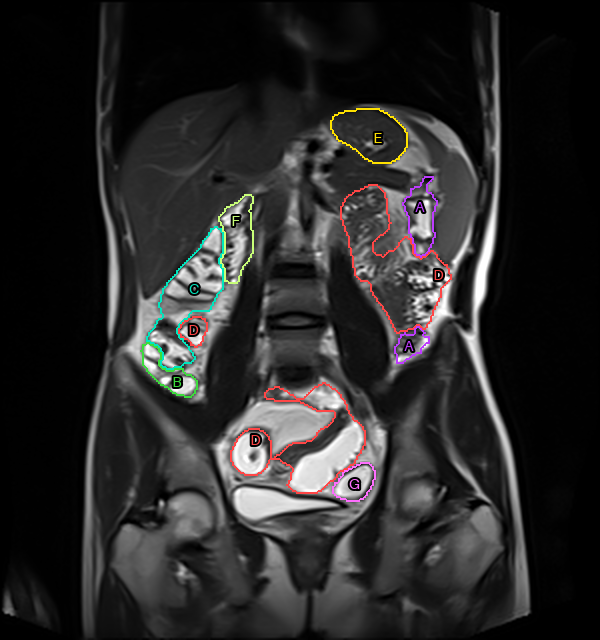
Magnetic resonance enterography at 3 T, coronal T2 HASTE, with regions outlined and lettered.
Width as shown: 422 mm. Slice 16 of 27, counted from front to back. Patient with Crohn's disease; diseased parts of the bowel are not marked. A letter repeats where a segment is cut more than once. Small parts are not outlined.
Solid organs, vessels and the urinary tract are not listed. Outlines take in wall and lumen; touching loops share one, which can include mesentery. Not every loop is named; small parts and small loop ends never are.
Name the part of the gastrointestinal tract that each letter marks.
A: descending colon
B: cecum
C: ascending colon
D: small intestine
E: stomach
F: duodenum
G: sigmoid colon